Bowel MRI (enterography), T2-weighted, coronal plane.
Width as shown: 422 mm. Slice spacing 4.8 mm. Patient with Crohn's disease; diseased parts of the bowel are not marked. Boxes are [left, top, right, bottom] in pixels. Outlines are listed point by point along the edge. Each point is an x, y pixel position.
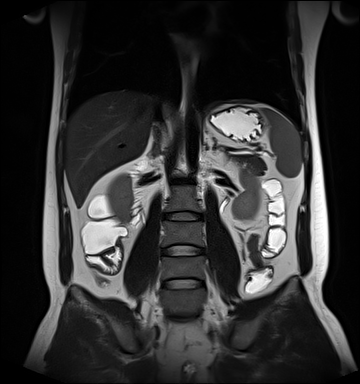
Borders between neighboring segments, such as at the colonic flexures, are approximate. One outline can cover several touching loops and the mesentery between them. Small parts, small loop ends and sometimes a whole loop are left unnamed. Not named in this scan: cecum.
Seen on this image: the stomach to the left of the midline, the duodenum to the right of the midline, the small bowel on both sides of the midline, the ascending colon to the right of the midline, the descending colon to the left of the midline and the rectum.
The stomach is seen at box [208, 105, 263, 142].
The duodenum lies in 2 separate regions: box [129, 188, 144, 226]; box [130, 161, 146, 177].
The small bowel appears in 2 parts: outline 121,240 124,252 122,266 117,273 117,276 103,275 106,280 109,280 108,287 98,287 93,280 94,273 85,262 84,254 95,254 105,248 117,249; box [246, 233, 262, 266].
Ascending colon: box [80, 193, 128, 253].
Descending colon, 2 separate parts: box [244, 260, 273, 294]; box [260, 178, 287, 259].
The rectum lies at box [181, 361, 196, 383].